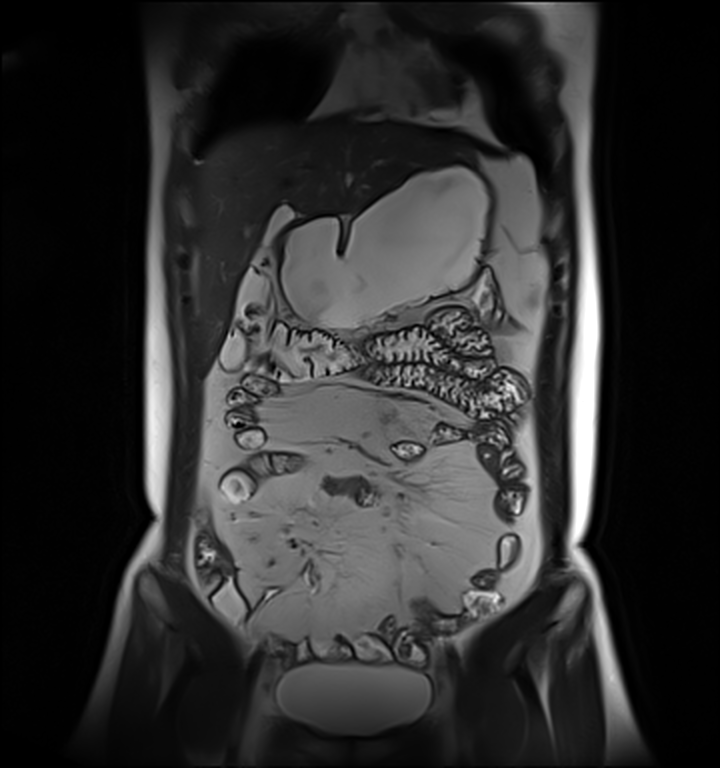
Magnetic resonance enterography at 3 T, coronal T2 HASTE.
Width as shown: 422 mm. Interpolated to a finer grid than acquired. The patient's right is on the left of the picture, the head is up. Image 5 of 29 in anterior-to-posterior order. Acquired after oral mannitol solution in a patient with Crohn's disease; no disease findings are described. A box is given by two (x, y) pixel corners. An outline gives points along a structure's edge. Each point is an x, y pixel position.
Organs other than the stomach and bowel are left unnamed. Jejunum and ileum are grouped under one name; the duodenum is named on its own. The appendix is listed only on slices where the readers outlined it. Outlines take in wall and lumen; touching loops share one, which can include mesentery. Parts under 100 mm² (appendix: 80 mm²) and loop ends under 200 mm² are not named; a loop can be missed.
Gastrointestinal tract on this slice:
- Stomach: box (272, 162)-(495, 331)
- Jejunum/ileum: outline (230, 566) (235, 566) (241, 574) (248, 604) (259, 600) (276, 584) (283, 588) (283, 593) (263, 611) (248, 611) (249, 621) (243, 627) (232, 625) (219, 613) (212, 613) (204, 603) (206, 592); outline (244, 374) (267, 376) (283, 386) (279, 395) (264, 397) (255, 408) (259, 425) (267, 432) (263, 447) (299, 452) (307, 458) (307, 463) (291, 475) (264, 479) (247, 501) (236, 505) (218, 491) (218, 480) (228, 468) (241, 464) (250, 453) (234, 443) (232, 430) (222, 421) (226, 411) (226, 392); outline (504, 532) (515, 532) (521, 546) (521, 555) (515, 565) (499, 574) (499, 581) (491, 590) (503, 596) (505, 603) (498, 605) (471, 629) (432, 635) (431, 643) (422, 643) (429, 654) (429, 665) (423, 669) (402, 669) (397, 663) (366, 665) (357, 661) (310, 661) (297, 667) (286, 667) (264, 649) (264, 638) (268, 634) (281, 634) (290, 640) (310, 634) (341, 634) (353, 640) (362, 632) (375, 630) (388, 614) (393, 614) (397, 623) (403, 624) (412, 617) (410, 604) (414, 600) (431, 602) (438, 614) (463, 612) (462, 592) (478, 589) (470, 583) (470, 576) (496, 565) (498, 538); box (320, 474)-(379, 507); outline (442, 304) (461, 304) (475, 312) (491, 332) (497, 363) (521, 372) (531, 386) (525, 419) (515, 432) (515, 449) (527, 466) (529, 499) (523, 513) (509, 525) (494, 513) (496, 482) (480, 465) (476, 444) (430, 443) (430, 432) (438, 422) (467, 428) (472, 423) (467, 415) (425, 391) (378, 387) (352, 373) (370, 361) (370, 352) (358, 338) (419, 324) (430, 310); box (388, 440)-(427, 463)
- Cecum: outline (194, 546) (203, 548) (212, 560) (233, 558) (233, 565) (221, 577) (216, 573) (204, 585) (192, 563)
- Ascending colon: outline (200, 512) (209, 514) (215, 539) (231, 550) (229, 559) (212, 559) (203, 547) (196, 545) (196, 516); box (218, 326)-(247, 373)
- Transverse colon: outline (248, 262) (271, 278) (277, 315) (284, 322) (304, 330) (321, 328) (346, 342) (357, 342) (367, 361) (358, 363) (351, 373) (290, 381) (287, 385) (280, 385) (267, 375) (238, 373) (248, 355) (248, 336) (239, 325) (234, 329) (228, 324) (236, 282); outline (488, 264) (491, 264) (491, 273) (487, 276) (487, 321) (484, 325) (468, 296) (470, 286)
- Descending colon: outline (490, 274) (499, 282) (505, 311) (523, 324) (521, 331) (492, 333) (486, 327)